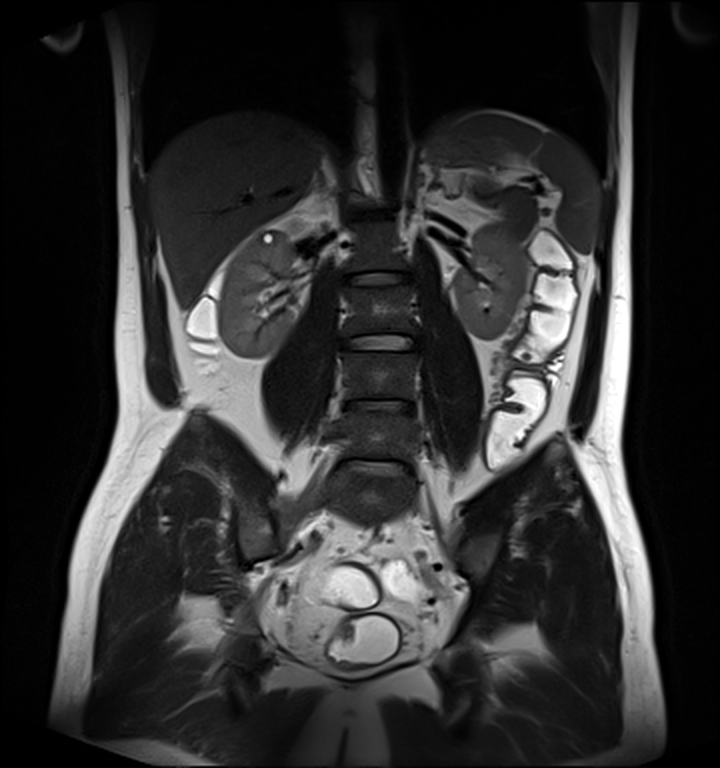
MR enterography, coronal T2-weighted HASTE.
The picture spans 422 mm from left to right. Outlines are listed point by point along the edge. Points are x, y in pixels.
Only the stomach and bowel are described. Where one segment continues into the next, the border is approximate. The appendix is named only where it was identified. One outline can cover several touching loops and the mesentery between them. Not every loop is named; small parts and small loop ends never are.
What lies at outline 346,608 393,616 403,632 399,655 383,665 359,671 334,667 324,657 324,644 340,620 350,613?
Rectum.
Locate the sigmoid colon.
Outline 394,558 407,560 421,582 421,593 415,601 384,597 371,611 362,611 340,609 320,599 320,574 330,564 349,560 377,572 384,560.
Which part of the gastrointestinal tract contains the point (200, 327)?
Ascending colon.
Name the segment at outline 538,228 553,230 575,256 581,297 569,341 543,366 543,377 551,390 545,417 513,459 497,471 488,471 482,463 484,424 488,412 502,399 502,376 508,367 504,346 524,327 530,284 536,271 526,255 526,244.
Descending colon.
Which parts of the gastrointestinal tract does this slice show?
This slice shows the jejunum/ileum on the patient's left, the ascending colon on the patient's right, the descending colon on the patient's left, the sigmoid colon and the rectum.